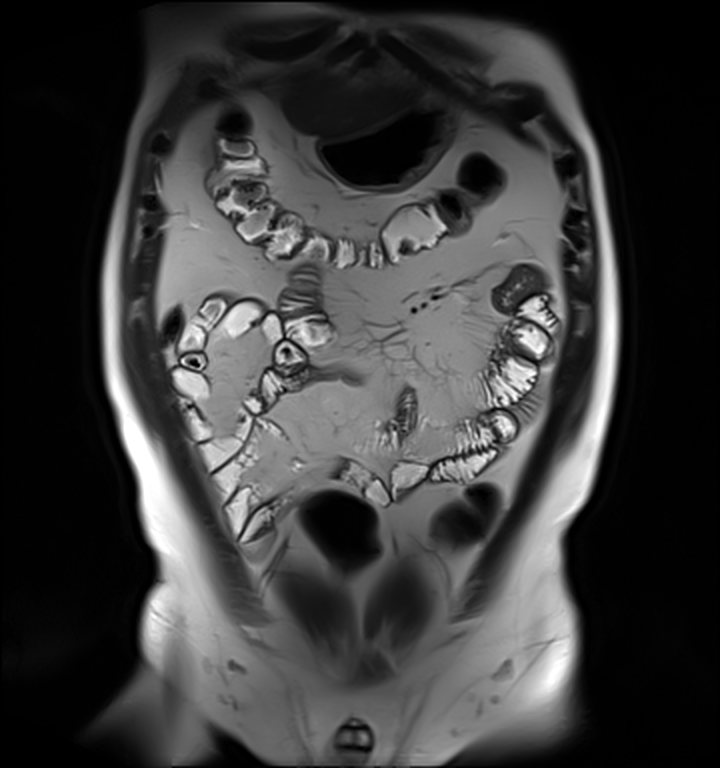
Bowel MRI (enterography), T2-weighted, coronal plane.
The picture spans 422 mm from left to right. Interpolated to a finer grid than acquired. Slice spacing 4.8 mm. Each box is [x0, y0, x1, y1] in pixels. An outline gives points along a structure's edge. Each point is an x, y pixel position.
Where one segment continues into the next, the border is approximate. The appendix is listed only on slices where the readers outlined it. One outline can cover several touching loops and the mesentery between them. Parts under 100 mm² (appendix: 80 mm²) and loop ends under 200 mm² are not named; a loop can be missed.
The slice passes through the stomach, the small bowel on both sides of the midline, the transverse colon on both sides of the midline and the sigmoid colon on both sides of the midline.
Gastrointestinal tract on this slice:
- Stomach: box [314, 100, 461, 195]
- Small bowel: outline 304,260 315,262 323,272 323,307 333,328 333,337 323,349 305,352 307,369 347,368 359,372 363,383 312,383 308,379 297,391 282,391 275,398 267,419 285,433 271,429 261,432 261,445 245,470 245,477 249,489 266,504 282,490 289,492 289,499 273,512 275,523 265,535 255,541 242,541 230,529 232,518 218,499 208,466 186,439 168,381 168,366 176,361 176,340 166,337 166,324 174,308 181,306 181,332 204,296 223,296 232,304 244,296 259,296 275,306 290,272, not counting the area inside outline 212,330 221,330 228,338 241,338 253,330 273,344 265,375 239,404 237,421 227,435 214,431 204,417 204,402 212,391 212,382 202,368 208,361 208,336; outline 526,260 535,260 545,268 549,278 545,291 557,308 557,345 541,374 547,397 535,423 519,434 501,461 469,485 422,481 415,493 397,503 370,501 344,485 332,471 340,454 377,472 386,486 388,466 404,459 401,447 387,451 362,447 362,442 374,435 374,424 388,419 392,398 404,386 417,390 419,427 403,445 419,454 424,464 441,460 458,447 454,422 456,418 469,418 484,407 478,389 478,368 498,349 496,328 504,316 492,307 490,290
- Transverse colon: outline 228,102 239,102 253,112 253,139 271,172 267,176 271,195 288,210 303,216 308,226 315,224 320,230 356,242 369,242 398,206 427,200 442,188 453,188 460,160 466,154 485,152 505,166 507,185 495,201 486,201 471,212 471,229 460,233 457,239 440,239 431,251 402,255 389,269 334,269 311,259 294,267 291,261 266,259 261,249 248,245 232,231 230,222 212,207 204,187 214,159 210,126
- Sigmoid colon: box [296, 490, 383, 575]; box [430, 482, 501, 545]